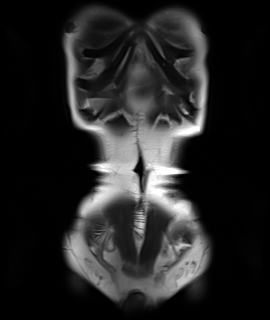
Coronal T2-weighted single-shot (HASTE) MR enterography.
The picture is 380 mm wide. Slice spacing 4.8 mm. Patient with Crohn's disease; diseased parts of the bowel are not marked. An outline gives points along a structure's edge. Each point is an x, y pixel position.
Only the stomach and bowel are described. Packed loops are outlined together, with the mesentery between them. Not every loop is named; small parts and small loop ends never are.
The slice passes through the jejunum/ileum.
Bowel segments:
- Jejunum/ileum: outline 97,222 105,223 104,230 112,238 114,244 112,250 107,250 101,245 97,244 92,238 91,230; outline 140,206 144,208 146,215 146,227 145,232 142,236 137,235 133,231 134,213 136,209